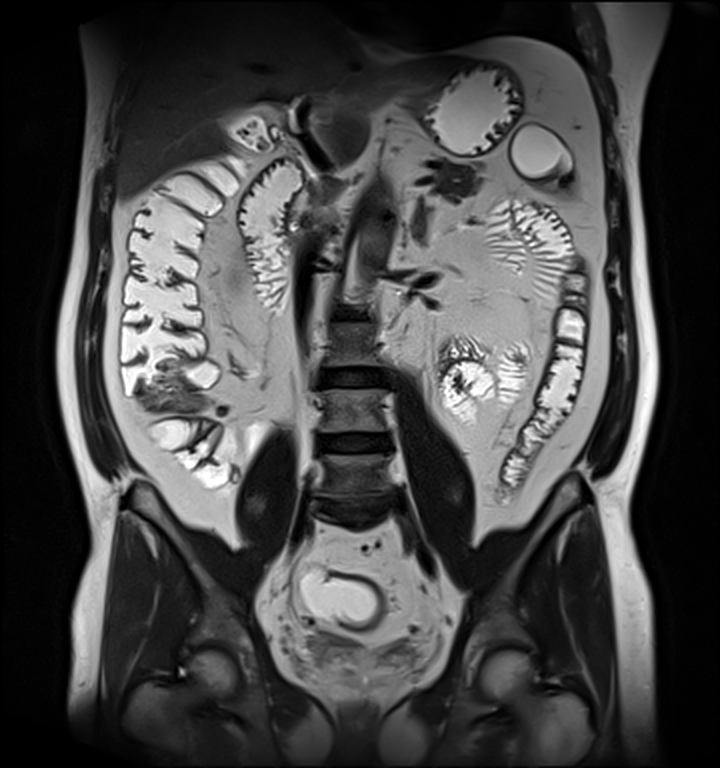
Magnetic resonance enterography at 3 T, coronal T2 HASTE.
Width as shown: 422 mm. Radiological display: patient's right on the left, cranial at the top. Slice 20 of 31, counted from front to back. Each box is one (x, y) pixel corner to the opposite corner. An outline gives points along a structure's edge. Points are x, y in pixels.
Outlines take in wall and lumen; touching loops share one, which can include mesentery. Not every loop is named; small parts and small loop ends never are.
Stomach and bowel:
- Stomach: box (416, 58) to (525, 157)
- Duodenum: outline 286,152 295,152 301,158 307,185 285,214 285,273 289,276 285,313 279,319 268,319 256,295 256,286 250,281 250,266 244,259 244,244 236,227 236,210 244,188 266,164 283,158
- Small intestine: box (148, 416) to (235, 491); outline 194,358 213,358 221,366 219,383 213,389 196,391 179,379 160,377 154,371 154,366 162,360 183,362; box (428, 334) to (533, 421); box (476, 196) to (573, 305)
- Appendix: box (228, 462) to (241, 483)
- Cecum: outline 140,358 151,358 153,371 160,378 173,378 200,394 209,394 211,407 189,415 173,411 160,415 144,411 141,403 122,397 120,366 124,360 127,366
- Ascending colon: outline 220,152 235,152 253,167 239,184 235,197 228,199 219,213 207,218 203,241 197,248 201,269 193,281 199,292 197,305 203,312 199,333 207,338 207,353 205,357 162,359 157,363 151,357 140,357 126,365 118,347 118,324 124,311 120,278 128,269 126,234 132,216 158,184 182,170 189,172 190,168 201,166
- Descending colon: box (506, 120) to (577, 197); outline 574,254 585,258 589,274 587,347 583,352 579,403 559,429 550,429 534,415 532,392 552,347 550,314 558,301 560,284 572,269
- Sigmoid colon: box (300, 564) to (387, 633); outline 528,414 557,433 533,462 517,501 498,507 492,499 492,492 498,485 496,472 504,452 516,443 518,430
- Rectum: box (336, 704) to (379, 731)